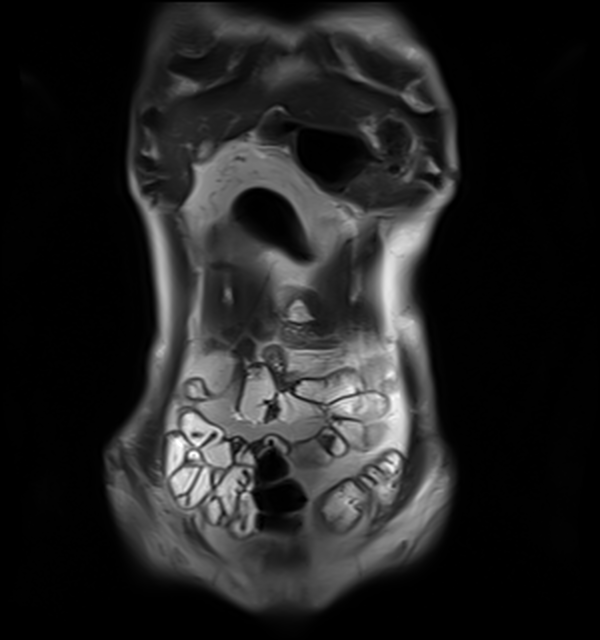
Bowel MRI (enterography), T2-weighted, coronal plane.
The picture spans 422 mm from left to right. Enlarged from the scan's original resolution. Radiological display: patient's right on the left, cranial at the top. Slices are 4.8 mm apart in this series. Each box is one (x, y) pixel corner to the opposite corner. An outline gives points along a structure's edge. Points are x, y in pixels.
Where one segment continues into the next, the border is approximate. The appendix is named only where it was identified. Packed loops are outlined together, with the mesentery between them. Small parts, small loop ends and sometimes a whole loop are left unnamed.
Seen on this image: the stomach, the jejunum/ileum on both sides of the midline, the transverse colon, the descending colon to the left of the midline and the sigmoid colon.
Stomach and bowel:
- Stomach: outline 276,110 302,124 351,126 365,134 372,144 378,143 374,135 376,124 382,118 395,118 419,134 421,153 413,173 399,186 395,201 366,211 322,191 296,165 287,145 274,145 260,137 260,126
- Jejunum/ileum: outline 228,328 251,338 258,352 268,344 279,344 285,350 287,367 300,376 323,376 349,366 363,376 370,388 389,398 389,409 381,418 385,426 383,439 371,449 350,449 343,457 336,457 321,467 298,467 286,461 275,447 266,449 255,462 255,485 251,492 257,510 253,520 255,529 245,537 234,537 225,527 210,525 197,507 178,507 168,489 168,480 160,469 162,440 168,430 176,427 180,406 197,408 210,422 221,426 228,436 241,436 248,442 266,434 279,434 288,442 305,440 324,425 324,418 298,419 293,423 274,419 259,425 238,421 234,417 234,406 240,382 232,379 236,358 222,335; box (184, 376) to (219, 401); box (254, 292) to (339, 349)
- Transverse colon: outline 250,186 271,188 293,204 313,252 309,263 296,263 279,249 256,241 230,221 230,206 234,198
- Descending colon: box (356, 448) to (405, 507)
- Sigmoid colon: outline 270,448 275,448 285,458 289,466 287,475 301,484 307,496 307,503 301,510 301,527 293,533 258,531 254,525 258,511 252,497 256,485 256,462; box (314, 476) to (373, 533)